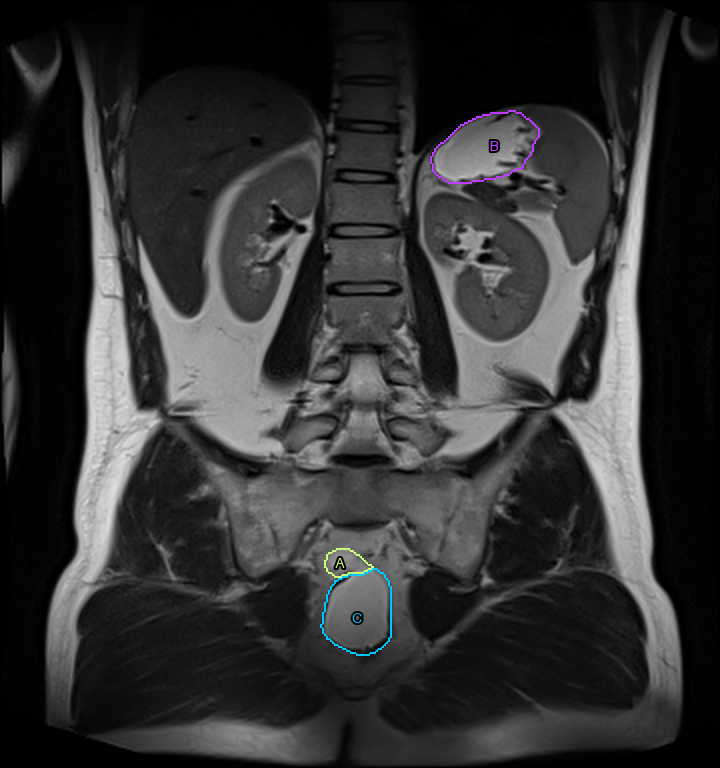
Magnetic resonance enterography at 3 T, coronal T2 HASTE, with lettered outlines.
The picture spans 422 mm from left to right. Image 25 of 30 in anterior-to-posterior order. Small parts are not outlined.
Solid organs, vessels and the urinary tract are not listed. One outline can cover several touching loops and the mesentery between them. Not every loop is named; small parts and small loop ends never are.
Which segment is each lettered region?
A: sigmoid colon
B: stomach
C: rectum